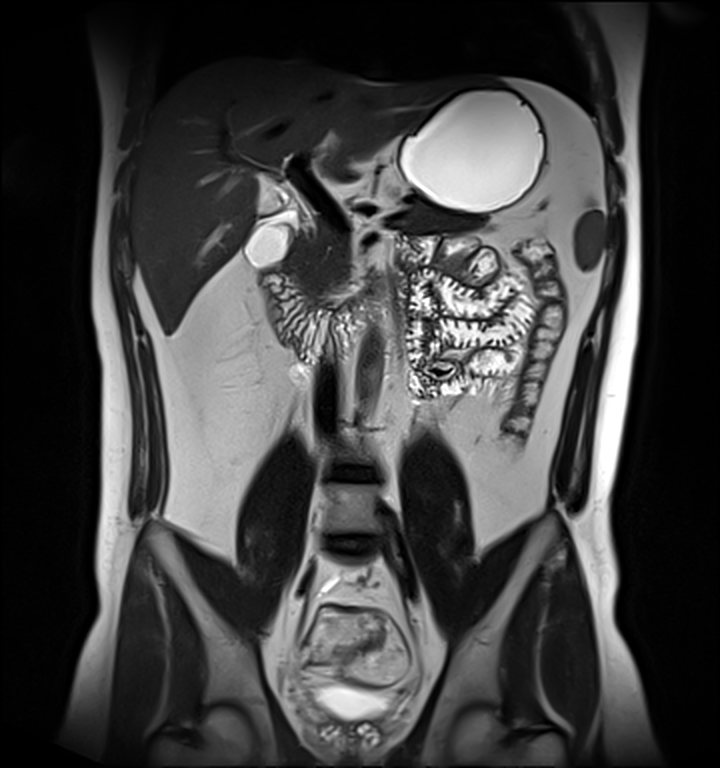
Coronal T2-weighted single-shot (HASTE) MR enterography.
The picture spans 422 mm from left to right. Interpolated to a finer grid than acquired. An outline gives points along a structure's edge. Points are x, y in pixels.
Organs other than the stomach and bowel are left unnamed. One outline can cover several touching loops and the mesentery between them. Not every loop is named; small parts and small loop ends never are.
The slice passes through the stomach on the patient's left, the duodenum on both sides of the midline, the small intestine on the patient's left, the descending colon on the patient's left and the sigmoid colon.
{"stomach": "outline (482, 80) (501, 80) (529, 98) (547, 134) (547, 165) (529, 195) (501, 213) (464, 213) (438, 207) (396, 171) (400, 140) (446, 94)", "duodenum": "outline (292, 200) (301, 206) (301, 223) (289, 251) (275, 269) (293, 276) (316, 306) (339, 304) (362, 289) (368, 272) (385, 274) (393, 268) (400, 236) (435, 236) (433, 241) (441, 242) (431, 265) (409, 276) (405, 305) (379, 328) (371, 341) (364, 341) (353, 350) (355, 357) (351, 361) (322, 355) (317, 363) (306, 363) (296, 357) (293, 349) (282, 347) (266, 319) (256, 270) (244, 261) (242, 244) (260, 216) (283, 210)", "small intestine": "outline (470, 232) (482, 244) (497, 248) (497, 275) (519, 274) (535, 300) (533, 325) (527, 332) (521, 369) (507, 409) (498, 407) (493, 391) (462, 391) (420, 399) (408, 387) (412, 360) (406, 345) (404, 306) (412, 289) (410, 278) (434, 267) (442, 245) (441, 241) (434, 241) (436, 236) (443, 242) (448, 236), minus the area inside outline (440, 344) (449, 346) (450, 348) (465, 348) (469, 353) (466, 353) (465, 357) (461, 361) (458, 361) (456, 356) (452, 355) (451, 353) (444, 355) (441, 359) (436, 359) (439, 358) (440, 354) (442, 353)", "descending colon": "outline (524, 236) (545, 238) (557, 250) (559, 275) (569, 302) (569, 325) (545, 378) (527, 447) (516, 451) (513, 441) (498, 441) (500, 420) (512, 407) (528, 334) (536, 310) (542, 305) (524, 277) (524, 268) (510, 255) (510, 248)", "sigmoid colon": "outline (324, 602) (381, 608) (399, 624) (411, 650) (411, 667) (399, 683) (389, 689) (360, 689) (333, 677) (316, 677) (300, 667) (300, 640)"}